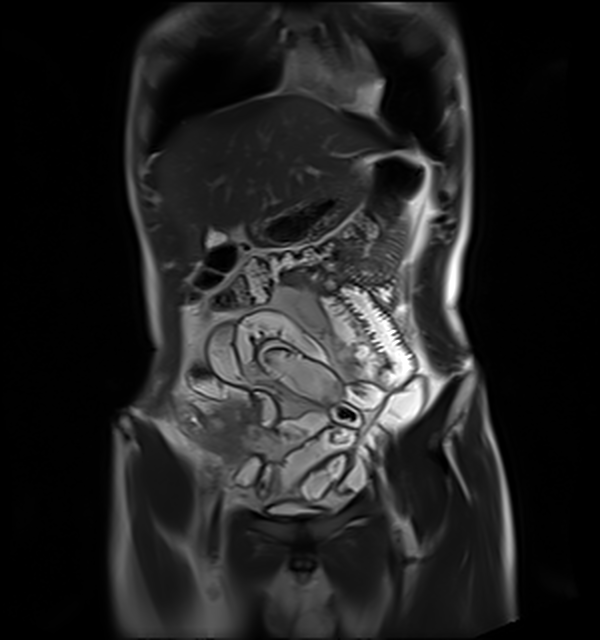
Bowel MRI (enterography), T2-weighted, coronal plane.
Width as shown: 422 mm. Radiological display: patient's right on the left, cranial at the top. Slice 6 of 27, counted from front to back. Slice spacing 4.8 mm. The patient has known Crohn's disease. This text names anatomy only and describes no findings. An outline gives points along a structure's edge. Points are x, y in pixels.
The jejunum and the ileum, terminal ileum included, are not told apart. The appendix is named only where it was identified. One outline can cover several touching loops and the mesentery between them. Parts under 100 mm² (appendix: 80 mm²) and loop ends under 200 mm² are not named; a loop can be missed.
Seen on this image: the stomach on both sides of the midline, the small bowel on both sides of the midline, the transverse colon on both sides of the midline and the sigmoid colon on the patient's left.
The stomach occupies outline 350,172 359,174 365,195 335,229 313,241 277,247 258,247 246,235 246,224 250,220 331,190 339,186.
The small bowel lies at outline 398,220 407,222 411,243 399,266 403,299 393,315 405,343 417,358 417,371 392,389 379,407 363,414 363,425 349,452 349,467 325,497 313,503 284,501 268,505 258,499 253,487 238,487 232,481 237,463 226,463 219,453 204,445 197,435 192,435 180,423 178,414 191,402 205,416 205,429 201,435 213,436 224,427 222,416 238,411 233,401 214,401 194,393 186,383 186,372 194,362 204,361 204,342 216,324 269,308 285,314 313,336 325,348 329,367 347,382 350,379 348,370 354,361 352,348 332,333 316,294 307,287 294,289 282,285 282,274 300,268 339,264 342,252 377,242, excluding the area inside outline 360,330 361,330 361,333 363,334 366,338 367,338 365,341 362,341 362,340 360,339, outline 252,364 292,394 321,409 308,409 295,417 284,417 280,402 269,389 250,387 246,383 244,368 and outline 242,424 257,424 291,447 279,461 268,459 257,451 246,451 238,439 238,428.
The transverse colon occupies outline 386,156 401,156 421,164 425,179 421,189 405,204 399,219 377,241 344,245 339,250 337,261 331,265 312,265 282,273 271,290 269,301 263,305 216,311 207,323 198,319 186,303 184,294 210,248 222,242 233,242 237,246 237,261 221,283 207,292 208,296 225,288 252,256 315,246 337,234 364,207 372,183 372,164.
The sigmoid colon lies at outline 412,378 413,381 408,381 408,384 427,384 429,390 421,413 387,442 383,453 369,470 369,483 363,491 353,495 338,495 336,484 348,471 352,452 372,423 384,398.